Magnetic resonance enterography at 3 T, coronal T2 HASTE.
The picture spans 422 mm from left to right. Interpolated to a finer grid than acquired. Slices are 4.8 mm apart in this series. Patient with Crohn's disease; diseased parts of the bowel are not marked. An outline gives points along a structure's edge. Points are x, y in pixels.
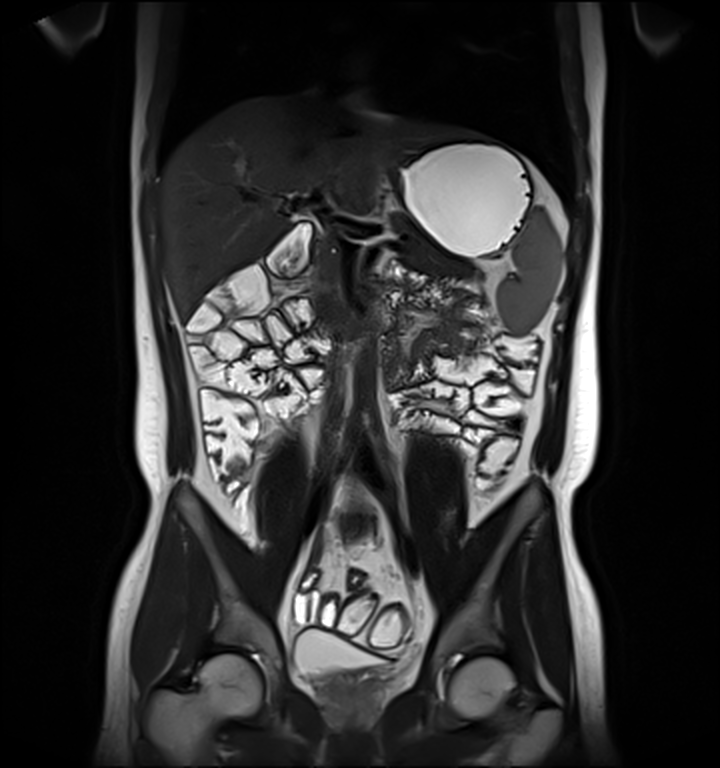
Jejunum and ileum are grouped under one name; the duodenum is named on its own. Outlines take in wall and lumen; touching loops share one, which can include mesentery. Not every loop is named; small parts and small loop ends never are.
Seen on this image: the stomach to the left of the midline, the duodenum on both sides of the midline, the small bowel on both sides of the midline, the cecum to the right of the midline, the ascending colon to the right of the midline, the transverse colon to the right of the midline, the descending colon to the left of the midline and the sigmoid colon.
Stomach and bowel:
- Stomach: outline 456,140 487,140 507,146 525,162 533,180 533,203 521,229 501,253 491,257 468,259 444,251 404,209 398,197 396,168 400,164 432,146
- Duodenum: outline 302,218 311,220 317,228 311,265 293,279 276,277 264,267 264,254 296,220; outline 314,322 321,322 326,326 328,324 341,324 343,326 343,333 341,335 351,336 353,334 355,339 328,339 327,337 316,337 312,331 312,324; outline 392,256 417,270 419,279 409,286 405,307 393,329 377,339 367,333 360,335 366,323 366,310 370,307 368,294 374,289 368,276 381,276
- Small bowel: outline 296,294 311,300 315,312 311,331 316,338 327,338 331,351 323,358 325,393 321,401 305,415 284,423 262,413 249,397 226,391 212,379 206,364 218,358 206,345 206,334 225,328 234,318 263,316; outline 306,566 321,570 317,584 320,592 335,592 341,600 331,629 298,625 292,617 292,598; outline 418,272 463,278 483,290 491,314 489,347 501,360 507,383 521,398 519,411 480,445 475,455 466,455 445,437 429,431 400,429 388,401 384,346 395,332 395,339 407,354 414,336 430,323 427,315 404,311 410,286 420,279, minus the area inside outline 420,400 439,400 447,406 447,413 422,407
- Cecum: outline 218,450 222,460 229,460 227,469 238,480 246,477 244,466 249,468 251,499 247,508 247,529 240,527 228,498 208,471 206,456
- Ascending colon: outline 184,332 203,338 213,360 205,364 211,379 226,392 249,398 257,408 261,431 253,448 251,467 246,467 239,457 233,461 222,459 219,449 211,455 204,451 196,397 198,382 182,343
- Transverse colon: outline 252,262 261,262 271,278 271,309 257,317 230,315 223,327 205,333 190,333 186,320 200,305 206,292 238,268
- Descending colon: outline 518,412 525,414 527,423 521,436 521,447 507,473 488,473 478,469 482,446; outline 500,332 535,334 543,342 535,391 529,399 522,399 506,379 502,358 492,345 492,336
- Sigmoid colon: outline 350,566 367,572 367,585 381,598 378,610 388,602 401,602 409,612 411,637 399,647 385,651 368,647 366,632 371,619 355,637 338,635 332,629 338,610 348,597 346,570